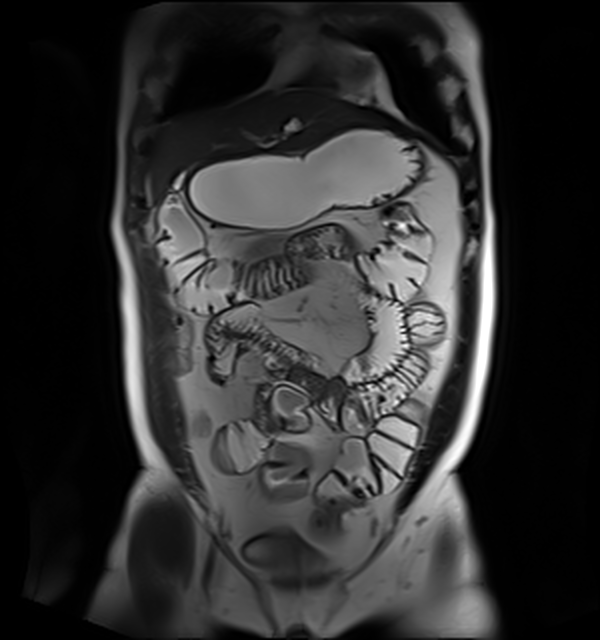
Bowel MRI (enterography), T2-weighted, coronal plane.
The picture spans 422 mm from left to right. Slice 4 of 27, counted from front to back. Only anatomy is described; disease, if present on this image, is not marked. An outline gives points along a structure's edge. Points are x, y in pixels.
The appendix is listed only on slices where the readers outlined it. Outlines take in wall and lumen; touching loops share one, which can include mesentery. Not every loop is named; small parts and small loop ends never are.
This slice shows the stomach on both sides, the small intestine on both sides, the transverse colon on both sides, the descending colon on the left side and the sigmoid colon on both sides.
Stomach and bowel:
- Stomach: outline 352,126 389,128 413,138 427,158 423,179 409,193 383,205 371,209 332,209 301,227 285,231 212,227 190,207 184,195 186,176 202,164 260,150 301,154 332,134
- Small intestine: outline 178,312 189,316 193,332 189,348 191,369 187,373 178,369 176,330 172,319; outline 326,222 345,226 357,240 359,253 347,261 329,257 310,259 313,277 307,285 260,301 257,319 272,334 315,354 319,358 317,369 324,376 335,376 350,356 366,347 370,337 366,316 358,305 363,276 380,290 390,286 397,288 410,280 421,282 425,278 419,299 433,302 443,310 447,320 445,339 429,350 431,369 411,397 397,411 386,409 380,413 359,435 332,431 310,407 310,400 301,389 276,381 265,404 271,431 275,432 275,441 267,457 249,473 222,473 210,459 214,434 220,426 249,418 254,413 256,386 269,382 270,376 262,365 262,358 248,351 237,358 233,375 223,385 216,385 206,371 208,350 204,345 204,326 208,318 230,309 232,290 240,283 250,264 262,258 281,256 288,240 302,228 313,228
- Transverse colon: outline 172,192 181,194 189,211 203,226 207,234 207,251 212,258 245,264 239,283 231,290 229,309 213,317 192,315 176,305 162,271 162,262 154,249 154,244 164,233 158,221 158,206; outline 398,200 409,202 417,217 429,228 433,234 433,251 427,275 421,281 410,279 397,287 390,285 380,289 360,275 348,260 360,252 369,252 386,237 378,212 382,206
- Descending colon: outline 408,400 423,404 425,415 419,422 421,433 413,448 409,471 400,481 387,465 364,447 362,436 370,433 372,424 380,416 397,414 400,406
- Sigmoid colon: outline 274,442 287,442 309,452 311,467 307,491 297,499 272,499 260,485 258,470 268,459; outline 278,384 289,384 307,396 311,427 305,433 272,431 266,404; outline 346,436 361,436 363,447 389,468 401,485 393,493 368,499 361,507 348,507 341,514 345,533 339,539 316,539 308,533 308,516 314,511 314,486 332,469